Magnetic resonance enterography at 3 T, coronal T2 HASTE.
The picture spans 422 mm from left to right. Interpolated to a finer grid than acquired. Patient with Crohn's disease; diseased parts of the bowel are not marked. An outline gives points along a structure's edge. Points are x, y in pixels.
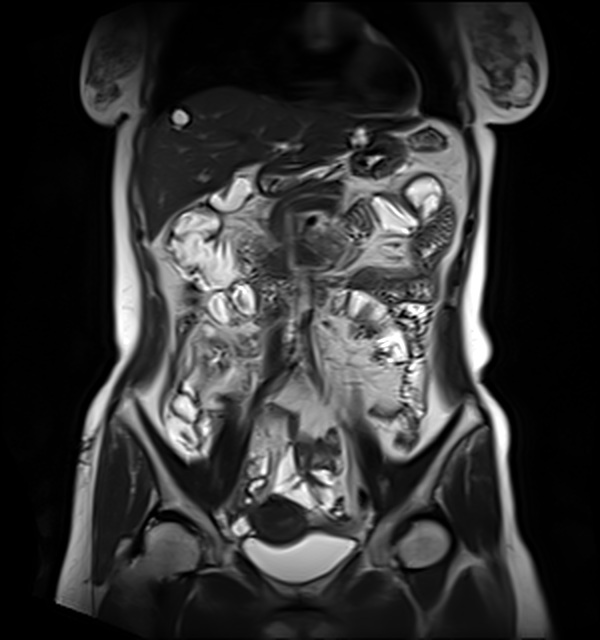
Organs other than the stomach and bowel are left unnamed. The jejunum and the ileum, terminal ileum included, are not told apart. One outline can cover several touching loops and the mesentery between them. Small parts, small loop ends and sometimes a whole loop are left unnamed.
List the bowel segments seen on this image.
The slice passes through the stomach, the duodenum, the small intestine (jejunum and ileum) on both sides of the midline, the cecum to the right of the midline, the ascending colon to the right of the midline, the transverse colon on both sides of the midline and the sigmoid colon to the left of the midline.
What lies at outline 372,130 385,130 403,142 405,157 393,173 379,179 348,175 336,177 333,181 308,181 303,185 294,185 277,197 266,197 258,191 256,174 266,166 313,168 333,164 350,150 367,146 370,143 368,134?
Stomach.
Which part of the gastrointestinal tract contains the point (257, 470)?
Small intestine (jejunum and ileum).
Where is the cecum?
Outline 172,360 175,362 175,389 169,411 193,430 193,449 172,441 164,431 160,417 164,386 172,379.
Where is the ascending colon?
Outline 188,284 195,286 195,297 199,300 197,307 203,308 205,315 191,322 176,353 176,326 178,320 190,311 182,307 182,294.
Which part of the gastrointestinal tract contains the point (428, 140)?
Transverse colon.